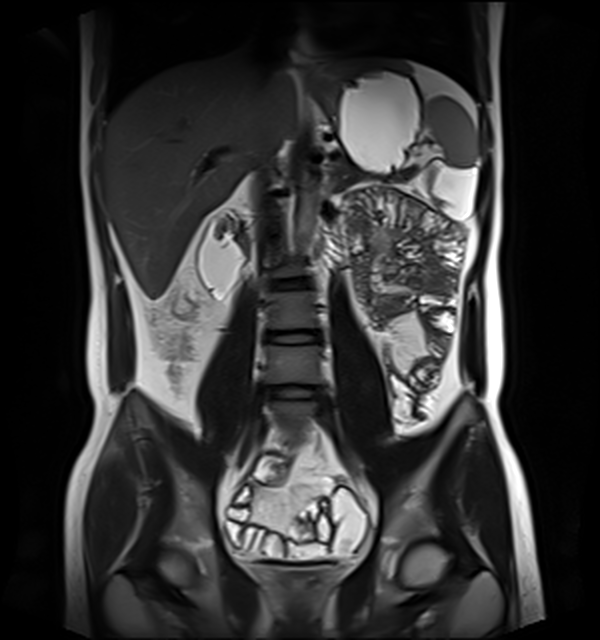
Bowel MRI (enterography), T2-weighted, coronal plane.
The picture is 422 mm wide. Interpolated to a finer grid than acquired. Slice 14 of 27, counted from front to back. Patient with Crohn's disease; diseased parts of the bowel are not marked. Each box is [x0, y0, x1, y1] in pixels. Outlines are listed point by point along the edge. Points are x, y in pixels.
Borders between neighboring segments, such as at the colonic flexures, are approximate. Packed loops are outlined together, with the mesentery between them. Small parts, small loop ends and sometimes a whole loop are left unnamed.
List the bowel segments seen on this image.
The slice passes through the stomach on the left side, the duodenum on both sides, the small intestine on both sides, the transverse colon on the left side, the descending colon on the left side, the sigmoid colon and the rectum.
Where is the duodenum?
Box [194, 208, 249, 301]; outline 340,204 345,210 345,241 349,249 339,263 328,267 323,273 318,273 314,271 312,264 320,253 322,232 336,221.
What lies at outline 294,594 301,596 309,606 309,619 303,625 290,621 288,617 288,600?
Rectum.
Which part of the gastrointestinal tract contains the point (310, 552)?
Small intestine.
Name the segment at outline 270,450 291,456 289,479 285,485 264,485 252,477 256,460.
Sigmoid colon.
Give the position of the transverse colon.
Outline 420,170 429,172 429,185 433,199 414,191 412,182.
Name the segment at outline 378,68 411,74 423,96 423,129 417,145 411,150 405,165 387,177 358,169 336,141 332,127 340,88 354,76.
Stomach.